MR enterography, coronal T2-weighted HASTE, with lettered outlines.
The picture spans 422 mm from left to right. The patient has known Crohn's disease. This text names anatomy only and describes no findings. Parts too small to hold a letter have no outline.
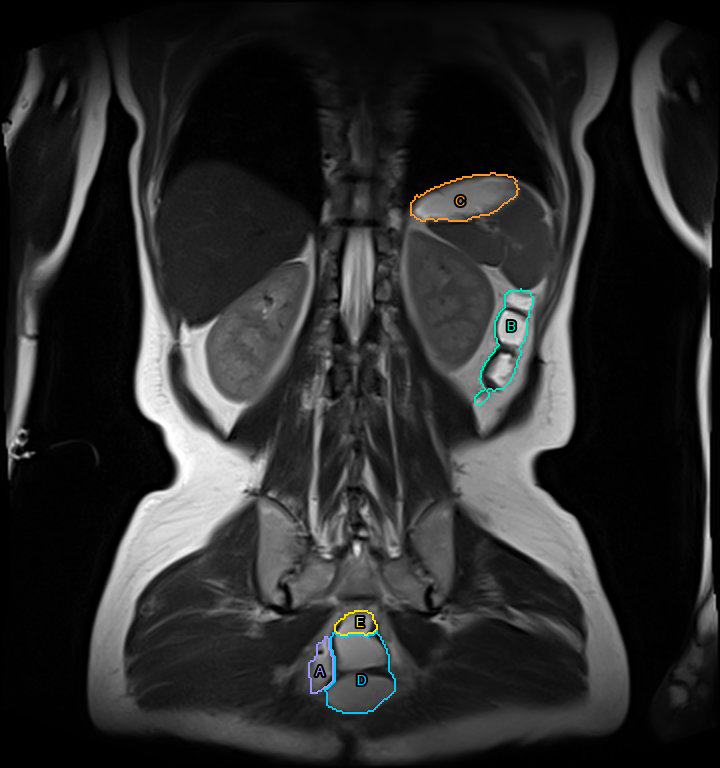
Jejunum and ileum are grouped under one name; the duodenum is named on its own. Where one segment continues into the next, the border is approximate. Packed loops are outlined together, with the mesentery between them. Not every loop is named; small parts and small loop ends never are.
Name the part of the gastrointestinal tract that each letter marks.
A: small intestine
B: descending colon
C: stomach
D: rectum
E: sigmoid colon